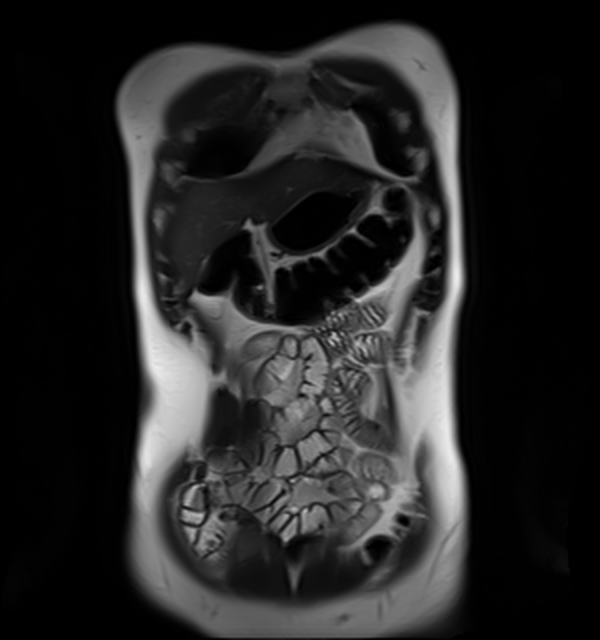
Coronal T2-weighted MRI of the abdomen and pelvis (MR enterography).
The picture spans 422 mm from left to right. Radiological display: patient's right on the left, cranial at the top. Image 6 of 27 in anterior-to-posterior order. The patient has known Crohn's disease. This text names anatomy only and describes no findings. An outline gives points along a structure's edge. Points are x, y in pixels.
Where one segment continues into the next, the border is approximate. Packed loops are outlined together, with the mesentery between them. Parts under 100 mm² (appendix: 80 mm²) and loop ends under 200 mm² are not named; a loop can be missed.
Seen on this image: the stomach, the small intestine on both sides of the midline, the transverse colon on both sides of the midline and the sigmoid colon to the left of the midline.
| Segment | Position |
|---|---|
| stomach | outline 348,178 365,180 371,186 371,199 365,211 333,241 303,255 284,253 270,243 266,230 274,220 304,196 337,186 |
| small intestine | outline 370,300 379,300 387,312 381,325 367,330 383,336 385,359 381,363 363,366 363,371 371,378 371,391 361,400 359,411 387,430 393,447 391,451 368,449 358,445 343,431 341,445 351,448 356,456 364,452 381,454 393,466 397,481 389,484 389,497 379,502 379,519 351,543 344,543 335,527 319,535 296,537 289,545 282,545 273,533 265,529 240,531 225,540 221,548 225,561 217,567 208,567 194,555 182,533 178,521 180,492 188,483 192,466 206,459 204,434 210,427 210,412 218,390 229,390 242,406 250,398 258,399 250,389 250,378 244,379 234,369 236,362 242,359 244,342 266,330 305,336 334,310, not counting the area inside outline 298,360 301,362 301,381 295,397 285,405 268,403 264,398 294,373, outline 314,410 319,412 319,417 313,429 293,443 280,441 276,433 280,420 295,424 305,420, outline 264,462 269,462 271,475 263,481 256,481 250,474, outline 210,472 219,476 219,479 208,479 208,474, outline 310,480 321,482 335,499 327,503 312,501 301,507 290,503 294,486 298,482 and outline 222,488 229,498 227,503 220,503 220,490 |
| transverse colon | outline 390,186 401,186 409,194 415,235 403,259 379,285 328,311 323,319 311,325 262,323 242,315 234,307 228,295 232,274 224,263 224,240 228,236 238,230 251,232 255,257 265,276 265,285 271,290 276,268 310,256 323,256 364,216 381,212 382,194 |
| sigmoid colon | outline 410,504 415,508 415,523 399,542 395,559 389,565 377,569 368,567 358,555 364,542 374,534 393,536 394,514 |